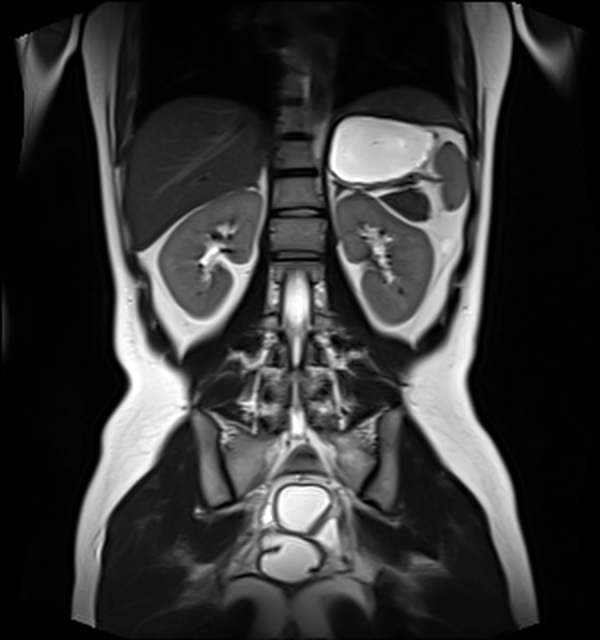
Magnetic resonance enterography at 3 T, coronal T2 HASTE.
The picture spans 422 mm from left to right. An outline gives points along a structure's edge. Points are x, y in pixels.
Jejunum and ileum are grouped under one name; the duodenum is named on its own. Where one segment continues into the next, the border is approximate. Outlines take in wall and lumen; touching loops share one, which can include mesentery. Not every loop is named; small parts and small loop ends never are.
Seen on this image: the stomach on the patient's left, the descending colon on the patient's left, the sigmoid colon and the rectum.
The stomach occupies outline 348,114 373,114 417,122 437,136 437,143 427,163 415,173 377,185 350,185 336,179 326,167 330,130.
Descending colon: outline 444,226 451,226 455,230 455,247 447,259 440,259 436,250 442,241 440,230.
The sigmoid colon occupies outline 330,516 335,520 337,526 337,537 341,548 339,559 332,557 326,551 324,544 316,535 324,529.
Rectum: outline 282,484 323,486 331,494 333,504 323,529 309,536 325,550 325,561 311,579 295,585 272,581 256,567 260,534 286,533 280,531 272,519 272,498.